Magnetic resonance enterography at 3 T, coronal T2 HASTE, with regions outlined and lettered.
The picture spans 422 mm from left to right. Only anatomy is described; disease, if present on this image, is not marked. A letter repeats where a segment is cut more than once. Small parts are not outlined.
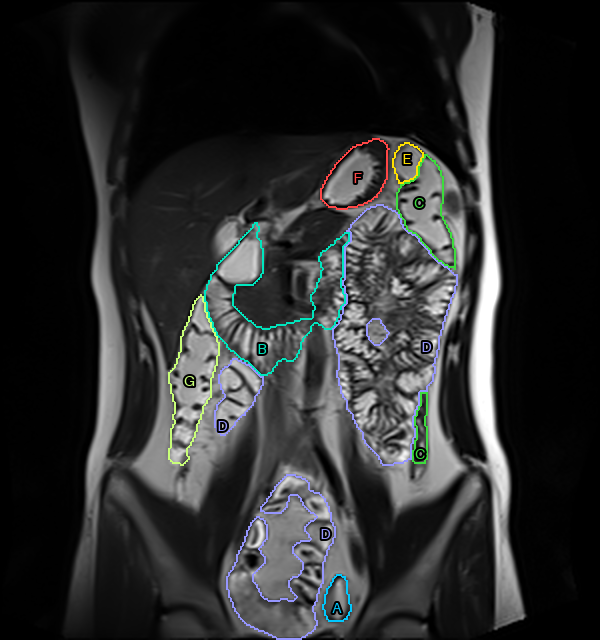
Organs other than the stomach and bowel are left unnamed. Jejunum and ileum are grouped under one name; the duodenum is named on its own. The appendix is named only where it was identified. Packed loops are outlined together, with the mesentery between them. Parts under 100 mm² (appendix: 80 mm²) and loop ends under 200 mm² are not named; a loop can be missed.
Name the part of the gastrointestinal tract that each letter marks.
A: sigmoid colon
B: duodenum
C: descending colon
D: small bowel
E: transverse colon
F: stomach
G: ascending colon